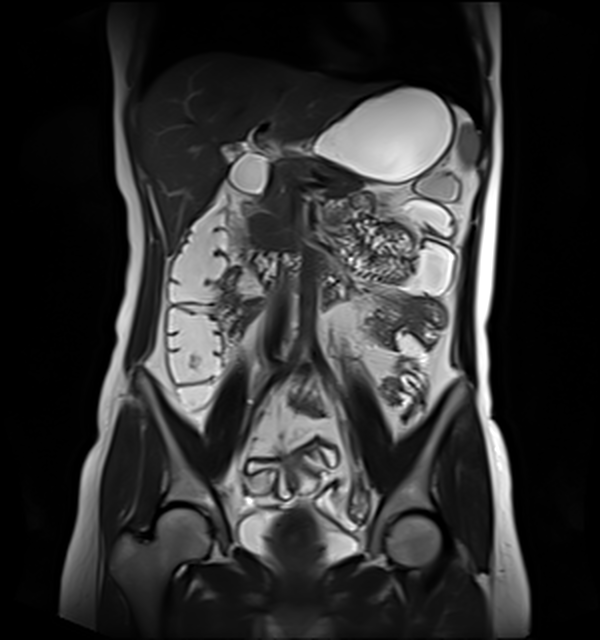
Coronal T2-weighted MRI of the abdomen and pelvis (MR enterography).
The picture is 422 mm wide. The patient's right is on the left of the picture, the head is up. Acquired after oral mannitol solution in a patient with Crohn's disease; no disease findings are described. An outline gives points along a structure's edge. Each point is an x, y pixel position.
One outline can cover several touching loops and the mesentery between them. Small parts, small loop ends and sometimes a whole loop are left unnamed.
This slice shows the stomach, the duodenum on both sides, the jejunum/ileum on both sides, the ascending colon on the right side, the transverse colon on the left side, the descending colon on the left side and the sigmoid colon.
The stomach occupies outline (400, 84) (435, 90) (455, 112) (453, 145) (435, 167) (407, 183) (388, 185) (360, 177) (310, 151) (314, 136) (358, 100).
The duodenum lies in 4 separate regions: outline (248, 150) (265, 154) (273, 166) (271, 183) (261, 195) (244, 195) (226, 181) (226, 168) (230, 162); outline (244, 244) (262, 250) (301, 250) (303, 267) (295, 279) (282, 279) (273, 291) (268, 291) (258, 283) (256, 276) (242, 261); outline (318, 258) (325, 262) (329, 271) (335, 276) (335, 281) (329, 287) (324, 287) (316, 275) (316, 260); outline (334, 198) (347, 198) (347, 205) (339, 223) (332, 225) (324, 219) (324, 206) (328, 200).
Jejunum/ileum, 4 separate parts: outline (230, 266) (241, 268) (237, 291) (244, 298) (259, 296) (263, 300) (259, 315) (245, 328) (241, 341) (233, 347) (228, 347) (222, 333) (222, 324) (216, 315) (218, 302) (222, 297) (220, 280); outline (314, 434) (323, 436) (341, 452) (337, 467) (319, 472) (319, 487) (309, 495) (294, 495) (289, 501) (268, 495) (251, 505) (246, 503) (242, 473) (246, 458) (287, 456) (298, 449) (300, 442) (309, 440); outline (294, 388) (317, 390) (325, 415) (316, 419) (292, 409) (288, 403) (288, 394); outline (360, 190) (375, 194) (375, 215) (380, 220) (395, 220) (415, 236) (417, 249) (411, 260) (411, 271) (405, 283) (401, 284) (403, 293) (408, 296) (441, 294) (439, 299) (447, 310) (447, 325) (439, 332) (439, 339) (429, 352) (427, 371) (410, 369) (399, 378) (401, 389) (391, 396) (395, 407) (386, 403) (378, 386) (386, 376) (396, 375) (394, 366) (398, 356) (380, 347) (362, 329) (364, 318) (382, 303) (382, 296) (391, 294) (394, 288) (370, 285) (354, 291) (347, 301) (338, 301) (329, 307) (322, 305) (320, 284) (329, 288) (336, 281) (334, 274) (345, 276) (348, 273) (330, 240) (340, 227) (342, 214) (348, 205) (348, 198) (344, 196).
Ascending colon: outline (222, 194) (229, 200) (229, 265) (219, 280) (221, 297) (215, 315) (221, 324) (225, 346) (223, 371) (207, 407) (201, 411) (188, 411) (176, 395) (164, 361) (168, 264) (180, 247) (190, 222).
Transverse colon: outline (436, 170) (451, 170) (461, 180) (461, 195) (449, 206) (457, 226) (451, 240) (455, 252) (453, 281) (447, 291) (439, 295) (408, 295) (402, 284) (406, 283) (412, 271) (412, 260) (422, 236) (402, 219) (400, 204) (414, 195) (412, 184) (420, 176).
The descending colon is seen at outline (410, 370) (427, 372) (433, 376) (435, 385) (431, 390) (429, 403) (419, 419) (406, 425) (400, 419) (402, 410) (396, 407) (392, 396) (402, 389) (400, 378).
The sigmoid colon is seen at outline (338, 478) (341, 483) (333, 498) (335, 507) (333, 511) (324, 513) (316, 507) (314, 500) (322, 488).